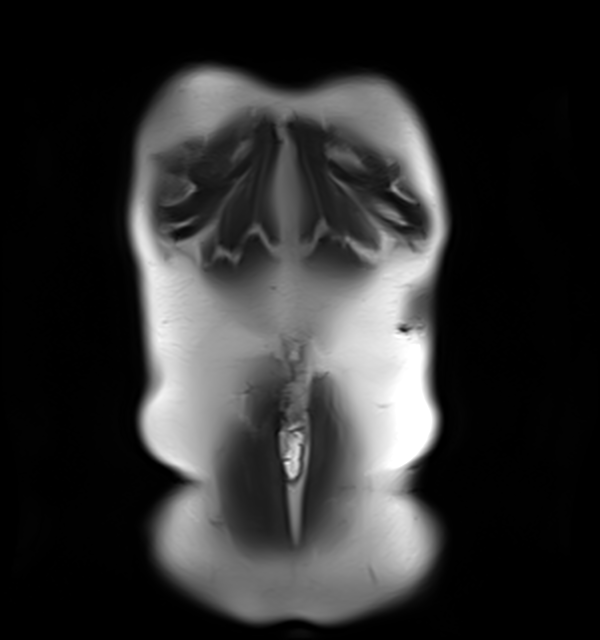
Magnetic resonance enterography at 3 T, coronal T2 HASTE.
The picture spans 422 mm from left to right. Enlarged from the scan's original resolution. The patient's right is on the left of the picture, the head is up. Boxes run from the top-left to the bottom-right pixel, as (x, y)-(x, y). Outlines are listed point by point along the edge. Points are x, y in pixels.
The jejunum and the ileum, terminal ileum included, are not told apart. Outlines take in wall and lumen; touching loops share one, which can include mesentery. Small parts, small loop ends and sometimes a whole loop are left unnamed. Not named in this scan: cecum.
This slice shows the small intestine (jejunum and ileum).
The small intestine (jejunum and ileum) occupies box (280, 414)-(305, 481).